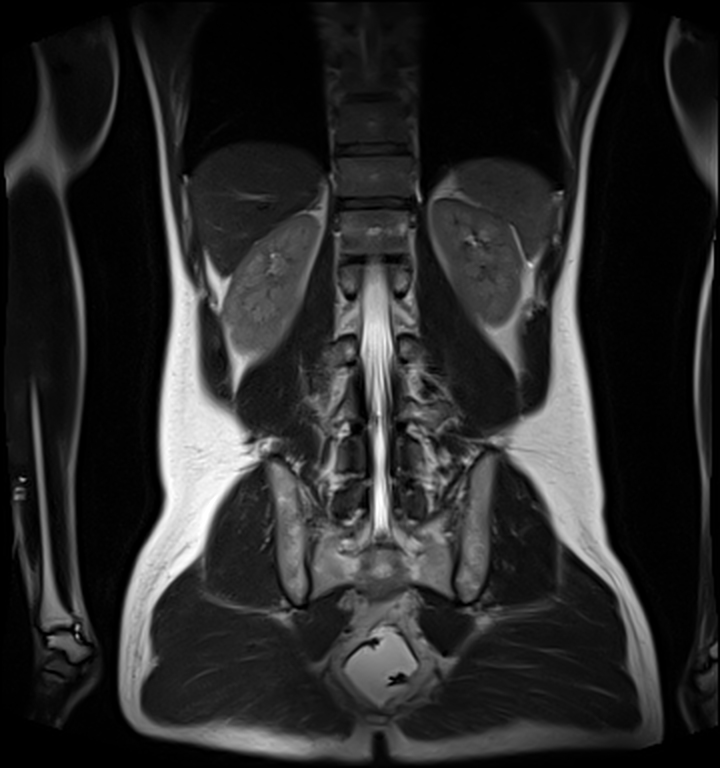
Coronal T2-weighted MRI of the abdomen and pelvis (MR enterography).
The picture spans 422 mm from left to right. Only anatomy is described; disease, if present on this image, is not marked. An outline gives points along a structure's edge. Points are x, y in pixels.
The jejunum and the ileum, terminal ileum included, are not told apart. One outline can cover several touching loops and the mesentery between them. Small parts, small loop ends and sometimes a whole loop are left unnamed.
This slice shows the rectum.
The rectum is seen at outline 378,622 397,624 419,658 419,671 383,707 374,707 356,693 340,671 346,654 365,640 368,630.